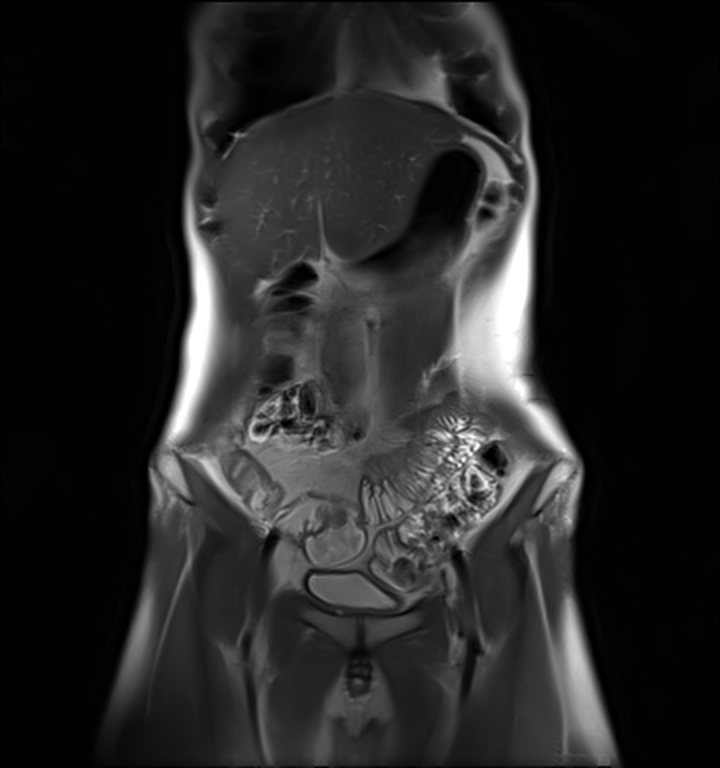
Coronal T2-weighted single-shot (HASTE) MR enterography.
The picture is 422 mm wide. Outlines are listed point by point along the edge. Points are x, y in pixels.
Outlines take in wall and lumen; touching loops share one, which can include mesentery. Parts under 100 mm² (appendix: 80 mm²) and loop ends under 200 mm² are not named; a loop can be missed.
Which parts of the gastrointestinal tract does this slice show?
Seen on this image: the stomach, the small bowel on both sides of the midline, the transverse colon on both sides of the midline, the descending colon to the left of the midline and the sigmoid colon.
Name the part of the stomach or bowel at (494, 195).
Transverse colon.
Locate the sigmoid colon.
Outline 392,524 429,556 429,583 417,593 398,593 391,585 374,579 364,567 372,534.
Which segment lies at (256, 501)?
Small bowel.
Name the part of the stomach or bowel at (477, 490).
Descending colon.
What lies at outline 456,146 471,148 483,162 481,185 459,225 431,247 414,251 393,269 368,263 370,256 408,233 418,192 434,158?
Stomach.